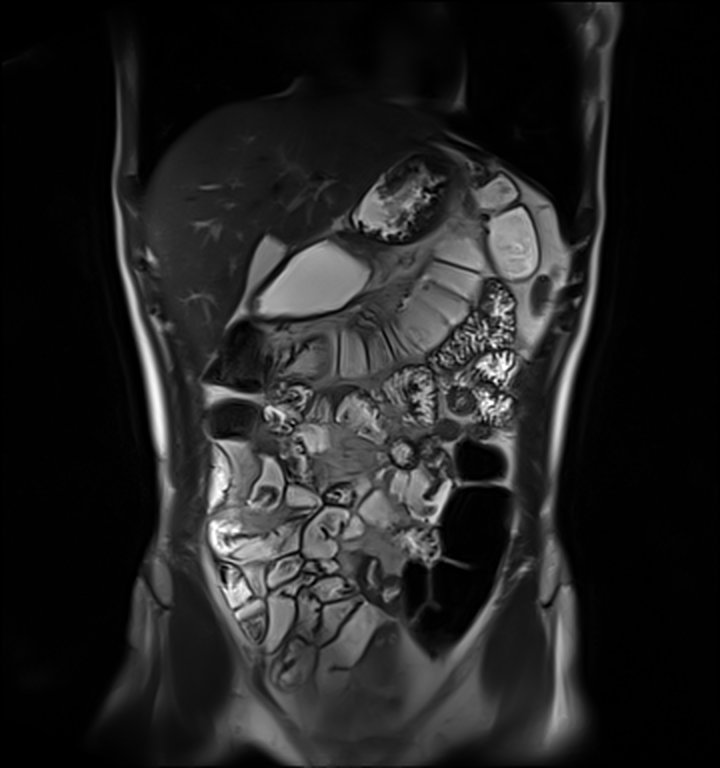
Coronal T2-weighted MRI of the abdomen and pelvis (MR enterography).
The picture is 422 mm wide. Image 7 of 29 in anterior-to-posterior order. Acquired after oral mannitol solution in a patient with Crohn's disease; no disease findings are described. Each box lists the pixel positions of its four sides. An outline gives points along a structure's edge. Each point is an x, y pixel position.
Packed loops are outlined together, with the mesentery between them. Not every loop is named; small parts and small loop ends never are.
This slice shows the stomach on both sides, the small intestine on both sides, the transverse colon on both sides, the descending colon on the left side and the sigmoid colon on the left side.
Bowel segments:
- Stomach: box left=248, top=236, right=373, bottom=323; box left=348, top=146, right=469, bottom=247
- Small intestine: outline (484, 278) (503, 280) (517, 300) (517, 351) (521, 363) (511, 386) (515, 398) (513, 425) (507, 431) (496, 431) (483, 443) (462, 437) (445, 444) (453, 458) (457, 485) (437, 522) (441, 551) (435, 561) (424, 563) (410, 557) (387, 531) (377, 527) (368, 527) (357, 541) (343, 546) (339, 557) (346, 570) (350, 569) (350, 552) (363, 552) (381, 562) (386, 576) (399, 578) (397, 605) (403, 615) (377, 610) (380, 622) (393, 622) (399, 630) (395, 655) (389, 661) (366, 657) (351, 671) (339, 675) (318, 669) (305, 683) (282, 689) (274, 681) (274, 656) (242, 633) (220, 593) (220, 580) (206, 541) (204, 482) (208, 436) (202, 427) (202, 416) (218, 400) (261, 400) (284, 371) (292, 344) (310, 336) (325, 336) (329, 352) (327, 375) (316, 379) (314, 388) (373, 390) (394, 368) (421, 364) (468, 319) (480, 297), minus the area inside outline (440, 400) (443, 400) (443, 403) (445, 404) (445, 407) (447, 408) (447, 411) (452, 416) (455, 416) (455, 417) (450, 417) (449, 415) (442, 415) (440, 413), outline (384, 408) (397, 408) (399, 421) (404, 426) (419, 426) (429, 428) (429, 431) (415, 439) (390, 435), outline (332, 424) (345, 426) (379, 450) (379, 463) (369, 475) (339, 481) (328, 481) (320, 475) (316, 458) (330, 447), outline (224, 440) (251, 444) (257, 475) (243, 503) (252, 512) (275, 512) (283, 508) (287, 515) (275, 527) (263, 533) (248, 533) (239, 519) (224, 513) (232, 485) (232, 460) (220, 445) and outline (396, 508) (399, 508) (400, 510) (403, 510) (403, 513) (405, 514) (405, 517) (407, 518) (407, 521) (404, 521) (403, 519) (400, 519) (400, 516) (396, 513); box left=348, top=308, right=379, bottom=333
- Transverse colon: box left=202, top=318, right=281, bottom=393; outline (454, 232) (473, 234) (485, 252) (481, 291) (465, 321) (417, 363) (402, 363) (385, 373) (355, 381) (330, 377) (326, 336) (338, 328) (362, 334) (383, 328) (434, 255) (438, 240); box left=464, top=162, right=521, bottom=221
- Descending colon: outline (462, 438) (491, 444) (505, 454) (507, 475) (495, 483) (513, 494) (513, 521) (509, 545) (487, 605) (447, 653) (430, 657) (414, 641) (410, 628) (412, 618) (422, 607) (430, 566) (442, 557) (438, 535) (442, 512) (456, 488) (466, 485) (458, 479) (452, 457) (456, 442); box left=482, top=200, right=541, bottom=283
- Sigmoid colon: outline (410, 558) (421, 560) (429, 571) (425, 576) (425, 593) (419, 611) (411, 619) (404, 619) (404, 612) (398, 605) (400, 572)